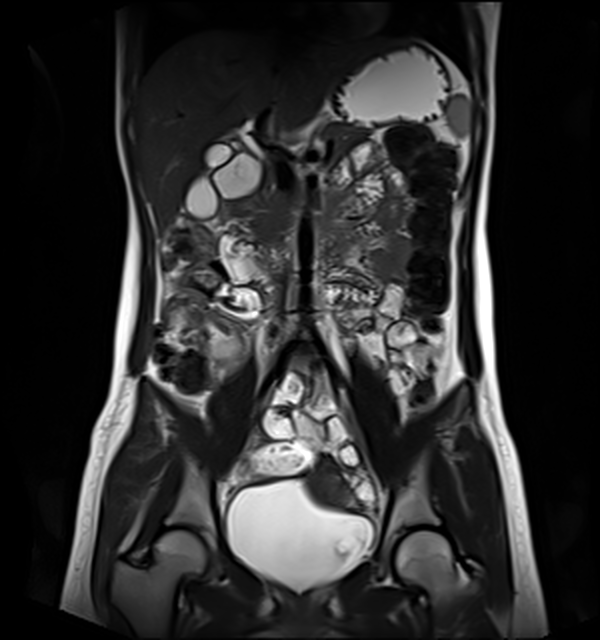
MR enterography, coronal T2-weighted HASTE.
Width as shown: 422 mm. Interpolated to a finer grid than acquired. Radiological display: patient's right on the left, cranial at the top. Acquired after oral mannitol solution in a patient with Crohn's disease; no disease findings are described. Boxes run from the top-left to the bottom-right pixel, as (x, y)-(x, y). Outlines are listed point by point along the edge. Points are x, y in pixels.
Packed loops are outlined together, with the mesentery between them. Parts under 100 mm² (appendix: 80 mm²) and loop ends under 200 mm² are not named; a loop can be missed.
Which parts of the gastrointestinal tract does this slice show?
This slice shows the stomach on the patient's left, the duodenum on both sides of the midline, the small intestine on both sides of the midline, the cecum on the patient's right, the ascending colon on the patient's right, the transverse colon on the patient's left, the descending colon on the patient's left and the sigmoid colon.
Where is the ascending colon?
Box (158, 214)-(223, 315).
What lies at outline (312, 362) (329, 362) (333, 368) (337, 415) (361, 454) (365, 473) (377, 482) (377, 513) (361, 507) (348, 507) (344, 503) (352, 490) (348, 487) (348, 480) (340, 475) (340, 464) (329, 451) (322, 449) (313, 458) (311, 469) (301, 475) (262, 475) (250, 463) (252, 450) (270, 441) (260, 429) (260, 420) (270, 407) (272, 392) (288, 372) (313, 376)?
Small intestine.
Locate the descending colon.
Box (382, 122)-(459, 173).
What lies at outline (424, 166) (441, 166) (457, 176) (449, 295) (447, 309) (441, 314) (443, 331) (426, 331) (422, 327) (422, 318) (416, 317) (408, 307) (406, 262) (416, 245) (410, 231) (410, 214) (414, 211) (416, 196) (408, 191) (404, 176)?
Transverse colon.